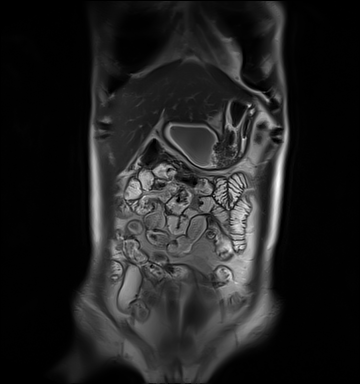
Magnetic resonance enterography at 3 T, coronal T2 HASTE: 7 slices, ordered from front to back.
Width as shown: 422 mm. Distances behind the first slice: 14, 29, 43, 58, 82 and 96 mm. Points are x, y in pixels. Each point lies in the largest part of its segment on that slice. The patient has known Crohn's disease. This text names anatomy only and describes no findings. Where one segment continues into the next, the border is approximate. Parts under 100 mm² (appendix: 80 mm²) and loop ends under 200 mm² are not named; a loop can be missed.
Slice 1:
Stomach (200, 144), small intestine (237, 226), cecum (116, 271), transverse colon (153, 154), descending colon (239, 300).
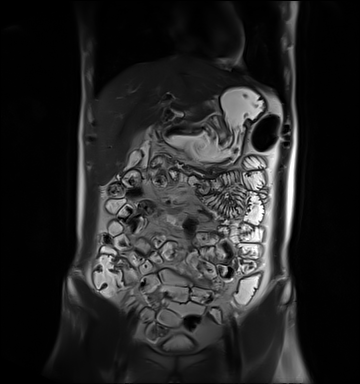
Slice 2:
Stomach (241, 105), small intestine (259, 217), cecum (108, 281), ascending colon (106, 254), transverse colon (139, 158), descending colon (247, 286), sigmoid colon (220, 316).
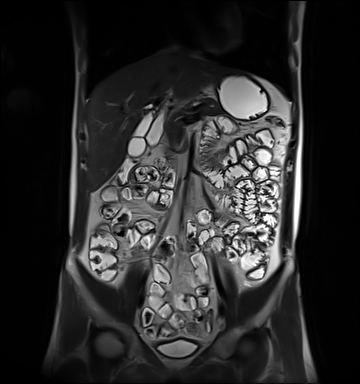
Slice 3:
Stomach (241, 97), duodenum (156, 131), small intestine (267, 217), cecum (104, 272), ascending colon (102, 238), transverse colon (241, 146), descending colon (257, 274), sigmoid colon (208, 317).
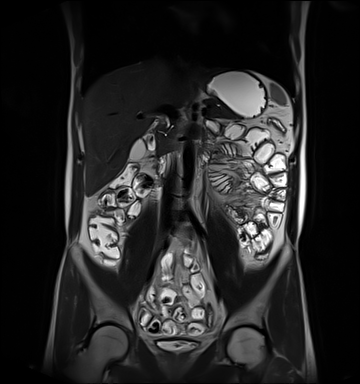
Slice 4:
Stomach (244, 93), duodenum (213, 127), small intestine (281, 165), ascending colon (102, 228), transverse colon (256, 135), descending colon (262, 255), sigmoid colon (210, 313).
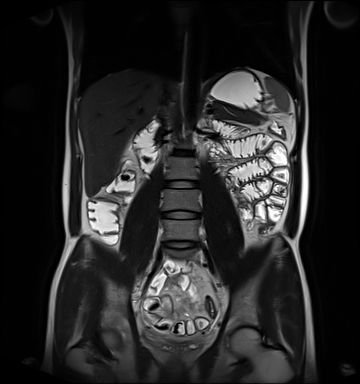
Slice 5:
Stomach (241, 88), duodenum (144, 144), small intestine (283, 158), ascending colon (102, 211), descending colon (275, 129), sigmoid colon (210, 307).
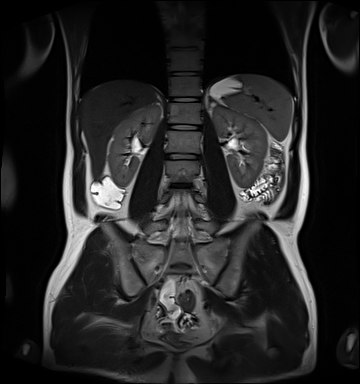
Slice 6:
Stomach (231, 85), small intestine (162, 299), ascending colon (105, 193), descending colon (276, 150), rectum (173, 339).
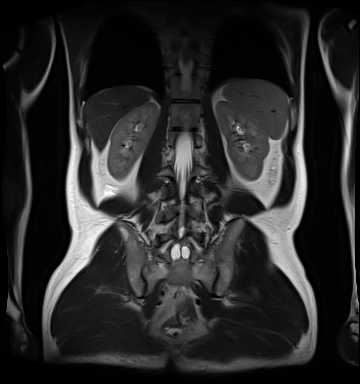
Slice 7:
Rectum (185, 312).
Course from stomach to rectum: stomach on slices 1, 2, 3, 4, 5 and 6; duodenum on slices 3, 4 and 5; small intestine on slices 1, 2, 3, 4, 5 and 6; cecum on slices 1, 2 and 3; ascending colon on slices 2, 3, 4, 5 and 6; transverse colon on slices 1, 2, 3 and 4; descending colon on slices 1, 2, 3, 4, 5 and 6; sigmoid colon on slices 2, 3, 4 and 5; rectum on slices 6 and 7.